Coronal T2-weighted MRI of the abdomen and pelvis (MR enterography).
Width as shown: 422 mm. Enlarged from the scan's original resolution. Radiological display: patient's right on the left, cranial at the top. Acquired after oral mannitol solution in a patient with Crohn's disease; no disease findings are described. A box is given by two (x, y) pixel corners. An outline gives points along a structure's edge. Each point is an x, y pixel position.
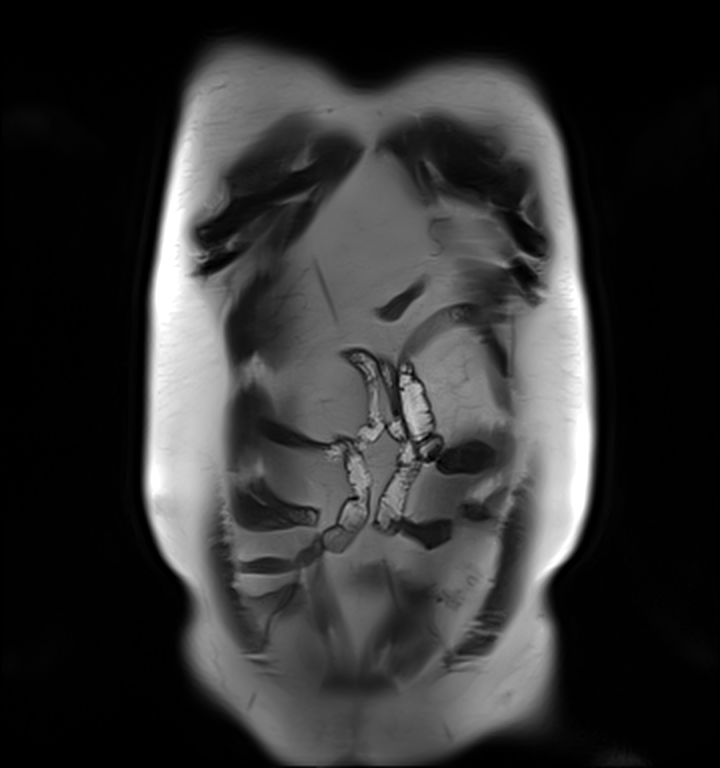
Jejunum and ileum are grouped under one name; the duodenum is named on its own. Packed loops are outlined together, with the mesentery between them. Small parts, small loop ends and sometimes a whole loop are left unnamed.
Seen on this image: the jejunum/ileum on both sides.
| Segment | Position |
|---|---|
| jejunum/ileum | box (244, 480)-(321, 529); outline (460, 302) (481, 306) (485, 321) (481, 325) (446, 329) (411, 361) (427, 390) (435, 427) (443, 441) (451, 446) (472, 438) (481, 440) (495, 452) (495, 463) (481, 475) (444, 475) (433, 463) (424, 463) (409, 488) (405, 508) (414, 522) (447, 518) (453, 526) (451, 537) (428, 549) (401, 533) (386, 535) (368, 521) (341, 553) (324, 551) (313, 561) (294, 565) (283, 573) (254, 571) (252, 562) (260, 558) (293, 562) (314, 536) (336, 519) (340, 504) (350, 495) (342, 462) (322, 449) (324, 442) (331, 442) (336, 436) (355, 436) (366, 419) (368, 392) (364, 380) (357, 369) (342, 359) (342, 350) (365, 348) (380, 358) (397, 360) (414, 328) (434, 312), minus the area inside outline (384, 434) (399, 444) (399, 451) (395, 456) (395, 469) (385, 482) (372, 513) (372, 474) (364, 457) (364, 448); outline (262, 416) (267, 416) (278, 428) (291, 430) (300, 436) (307, 436) (312, 440) (317, 440) (319, 447) (317, 449) (306, 449) (301, 445) (280, 443) (273, 435) (262, 429) (260, 425); outline (420, 280) (423, 291) (397, 319) (386, 321) (376, 313) (378, 308) |